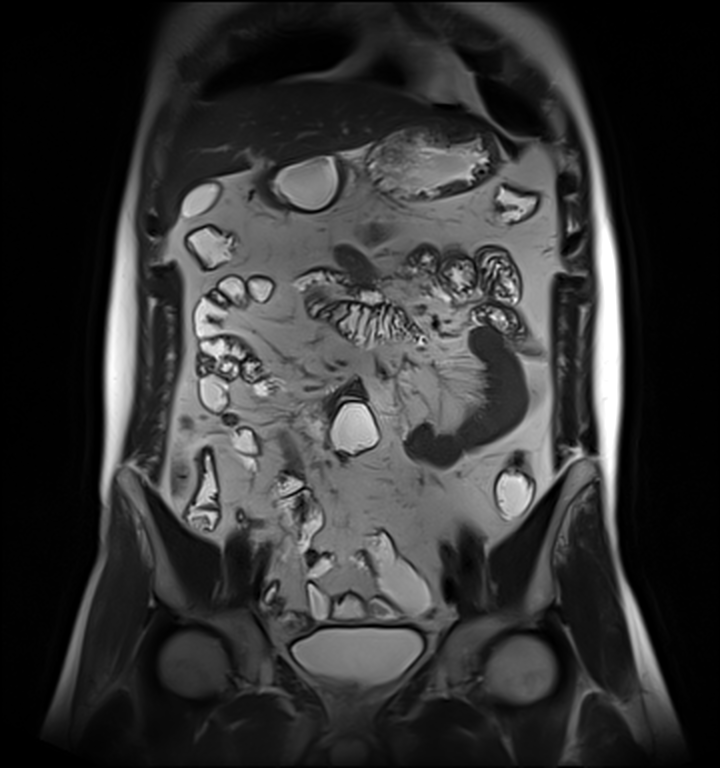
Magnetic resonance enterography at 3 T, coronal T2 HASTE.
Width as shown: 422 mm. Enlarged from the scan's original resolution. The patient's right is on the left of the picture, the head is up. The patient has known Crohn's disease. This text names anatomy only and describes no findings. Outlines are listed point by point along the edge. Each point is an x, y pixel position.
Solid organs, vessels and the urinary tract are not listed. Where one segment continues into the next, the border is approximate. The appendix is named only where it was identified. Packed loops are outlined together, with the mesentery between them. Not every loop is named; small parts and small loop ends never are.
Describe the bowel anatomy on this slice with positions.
The stomach lies at outline 458,118 477,118 489,124 499,154 495,175 465,193 392,201 376,193 369,183 350,177 341,197 319,213 272,207 260,193 258,182 262,174 278,164 322,152 357,162 376,140 394,128.
Small bowel, 7 separate parts: outline 202,446 213,448 217,464 221,519 213,531 198,531 182,517 196,487 198,474 194,458; outline 228,274 242,278 263,274 275,282 275,291 265,303 230,309 223,322 223,331 243,338 261,358 263,369 277,382 273,395 265,399 256,397 241,379 229,384 229,409 261,440 255,475 242,467 230,443 232,430 217,415 206,411 196,397 192,310 196,300; outline 290,456 295,456 297,469 325,514 325,525 311,545 320,552 327,550 337,556 335,567 320,577 317,585 328,594 353,590 364,598 375,596 393,610 397,616 395,619 347,623 328,621 292,631 282,627 262,609 260,600 270,580 279,580 279,595 288,610 303,612 306,609 304,562 294,545 294,536 280,527 270,501 270,488 276,476 288,465; outline 338,244 357,248 373,264 385,297 401,306 423,332 421,345 413,339 398,339 375,347 358,347 331,325 308,317 304,298 292,287 292,280 314,266 335,266 332,250; outline 354,378 363,382 367,399 342,399 333,407 326,407 326,400; outline 372,222 389,226 391,235 385,241 368,247 360,241 360,230; outline 424,242 438,250 459,248 466,254 482,244 503,246 523,276 523,295 517,309 543,348 539,359 521,360 529,392 523,421 499,439 464,453 447,469 410,459 402,440 420,422 429,422 438,434 453,434 464,418 484,403 486,380 484,364 468,347 468,312 472,304 456,307 434,295 427,275 400,277 404,258.
Transverse colon, 2 separate parts: outline 202,224 215,224 233,232 237,240 233,257 211,271 200,269 184,247 184,234; outline 500,182 537,190 541,194 539,209 529,219 513,225 496,223 492,219 492,194.
The descending colon is seen at outline 514,450 523,450 527,454 529,473 535,480 535,493 521,515 504,519 494,503 492,488 498,472.
Sigmoid colon, 2 separate parts: outline 344,400 361,400 371,408 381,439 365,453 340,459 326,447 326,430 338,404; outline 376,530 389,532 399,553 431,584 435,613 429,619 402,617 376,597 374,576 364,555 366,538.